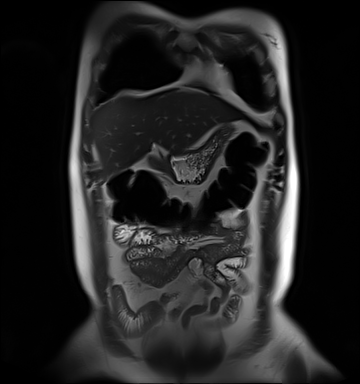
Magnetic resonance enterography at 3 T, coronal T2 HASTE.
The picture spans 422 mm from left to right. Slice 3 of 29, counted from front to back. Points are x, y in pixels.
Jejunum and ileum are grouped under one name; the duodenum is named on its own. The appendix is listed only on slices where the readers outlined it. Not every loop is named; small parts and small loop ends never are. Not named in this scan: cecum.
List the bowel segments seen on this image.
This slice shows the stomach on both sides of the midline, the small intestine on both sides of the midline and the transverse colon on both sides of the midline.
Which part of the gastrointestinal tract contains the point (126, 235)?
Small intestine.
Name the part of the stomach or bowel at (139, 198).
Transverse colon.
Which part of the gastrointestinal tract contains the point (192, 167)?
Stomach.